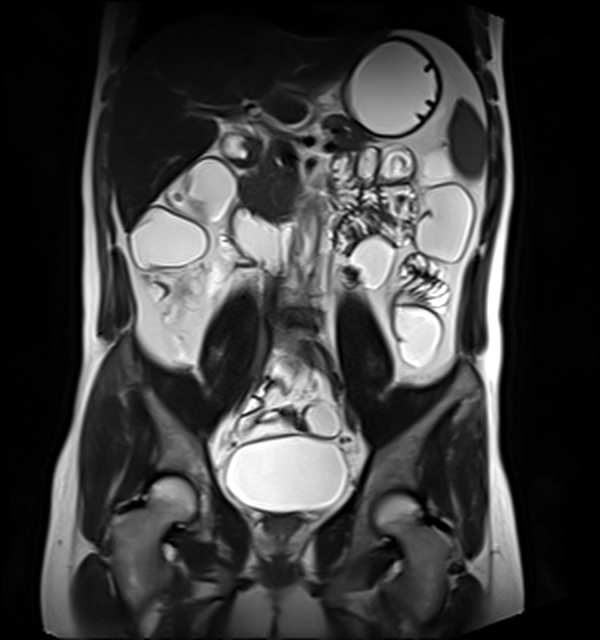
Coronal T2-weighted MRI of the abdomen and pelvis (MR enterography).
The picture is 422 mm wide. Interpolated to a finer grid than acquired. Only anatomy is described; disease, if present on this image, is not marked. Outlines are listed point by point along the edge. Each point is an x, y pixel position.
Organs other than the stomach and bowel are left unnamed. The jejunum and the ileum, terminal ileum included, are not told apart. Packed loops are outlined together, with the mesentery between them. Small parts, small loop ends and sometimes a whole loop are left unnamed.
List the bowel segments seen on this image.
Seen on this image: the stomach on both sides of the midline, the duodenum on both sides of the midline, the small intestine on both sides of the midline, the cecum on the patient's right, the ascending colon on the patient's right, the descending colon on the patient's left and the sigmoid colon.
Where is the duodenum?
Outline (342, 148) (357, 166) (363, 201) (339, 226) (333, 240) (333, 255) (322, 257) (309, 273) (300, 267) (299, 285) (295, 289) (284, 289) (257, 263) (242, 255) (228, 235) (230, 212) (236, 204) (241, 204) (258, 216) (293, 218) (299, 224) (300, 234) (306, 231) (302, 218) (309, 214) (317, 226) (311, 247) (319, 252) (322, 249) (320, 238) (324, 235) (324, 222) (320, 218) (328, 211) (324, 168) (326, 160).
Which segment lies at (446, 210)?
Descending colon.
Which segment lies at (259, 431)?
Small intestine.
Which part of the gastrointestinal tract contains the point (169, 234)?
Ascending colon.